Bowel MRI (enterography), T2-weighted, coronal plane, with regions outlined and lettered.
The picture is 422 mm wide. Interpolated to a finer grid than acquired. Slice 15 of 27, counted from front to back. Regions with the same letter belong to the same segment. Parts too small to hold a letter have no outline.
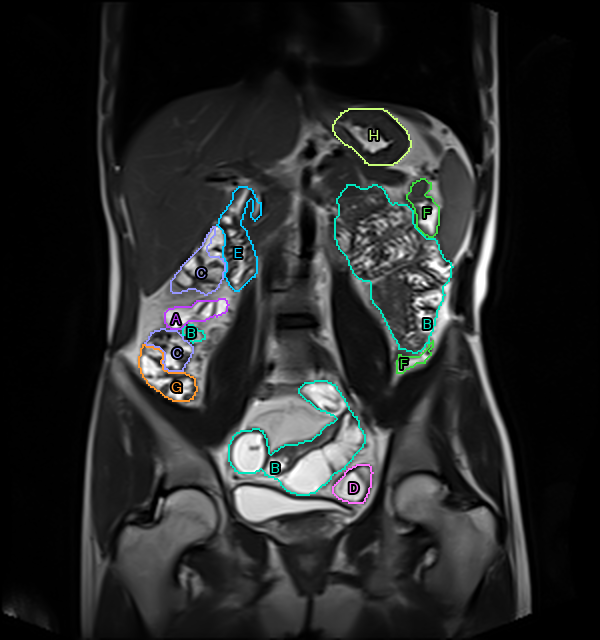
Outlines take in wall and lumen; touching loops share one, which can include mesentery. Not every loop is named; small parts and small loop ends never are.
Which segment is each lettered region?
A: transverse colon
B: small intestine (jejunum and ileum)
C: ascending colon
D: sigmoid colon
E: duodenum
F: descending colon
G: cecum
H: stomach